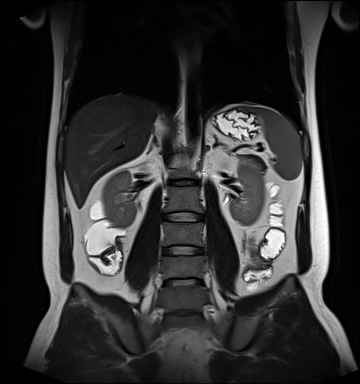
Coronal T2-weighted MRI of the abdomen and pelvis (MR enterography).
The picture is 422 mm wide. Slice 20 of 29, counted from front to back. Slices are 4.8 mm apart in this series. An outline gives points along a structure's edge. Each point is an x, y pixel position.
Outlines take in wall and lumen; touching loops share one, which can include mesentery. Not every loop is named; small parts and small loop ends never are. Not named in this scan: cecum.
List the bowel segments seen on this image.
Seen on this image: the stomach to the left of the midline, the small intestine on both sides of the midline, the ascending colon to the right of the midline and the descending colon to the left of the midline.
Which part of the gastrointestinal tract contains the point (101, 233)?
Ascending colon.
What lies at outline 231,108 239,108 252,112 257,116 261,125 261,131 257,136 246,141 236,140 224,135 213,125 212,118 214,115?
Stomach.
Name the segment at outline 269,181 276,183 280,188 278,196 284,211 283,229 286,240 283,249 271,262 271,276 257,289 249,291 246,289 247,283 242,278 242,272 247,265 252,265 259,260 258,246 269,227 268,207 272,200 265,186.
Descending colon.
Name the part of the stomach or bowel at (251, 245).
Small intestine.